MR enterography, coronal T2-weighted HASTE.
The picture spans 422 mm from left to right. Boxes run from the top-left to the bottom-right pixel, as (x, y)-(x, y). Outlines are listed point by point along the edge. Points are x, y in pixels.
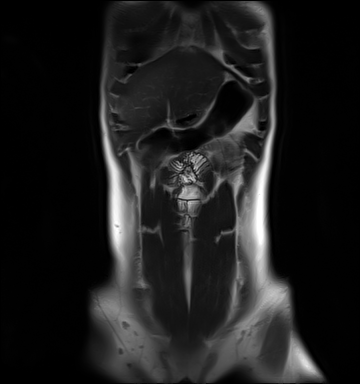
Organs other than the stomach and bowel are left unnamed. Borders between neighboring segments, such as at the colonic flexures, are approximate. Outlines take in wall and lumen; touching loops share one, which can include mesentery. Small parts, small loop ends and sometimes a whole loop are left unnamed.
The stomach is seen at outline (197, 108) (202, 108) (203, 113) (195, 123) (186, 126) (176, 125) (175, 121) (178, 118).
The small intestine occupies outline (223, 142) (232, 143) (239, 153) (245, 157) (244, 169) (235, 178) (212, 173) (210, 190) (201, 199) (191, 225) (186, 228) (183, 227) (179, 224) (179, 214) (171, 194) (174, 187) (166, 184) (165, 189) (159, 192) (156, 189) (156, 176) (163, 168) (168, 166) (173, 158) (179, 156) (183, 152) (194, 151) (199, 146) (207, 143), excluding the area inside outline (211, 153) (212, 153) (209, 156) (209, 158) (208, 158) (208, 157) (206, 155) (207, 155) (208, 154) (210, 154) and outline (229, 160) (229, 163) (228, 164) (228, 165) (227, 166) (226, 165) (225, 165) (229, 161).
The transverse colon occupies outline (230, 80) (237, 82) (244, 90) (247, 91) (252, 96) (253, 102) (247, 112) (228, 132) (213, 137) (194, 149) (183, 150) (177, 153) (151, 152) (139, 147) (141, 139) (159, 128) (168, 128) (175, 131) (199, 126) (213, 107) (219, 90).